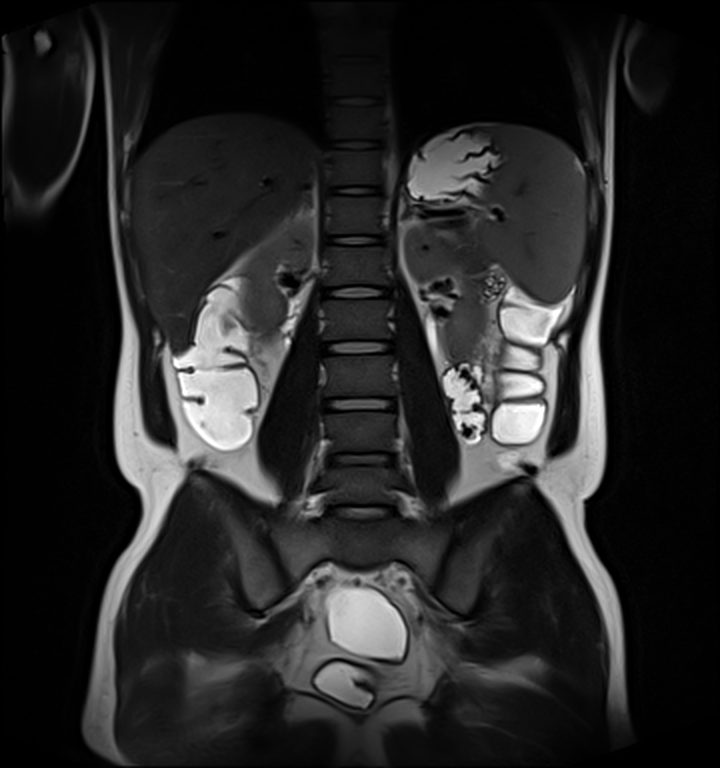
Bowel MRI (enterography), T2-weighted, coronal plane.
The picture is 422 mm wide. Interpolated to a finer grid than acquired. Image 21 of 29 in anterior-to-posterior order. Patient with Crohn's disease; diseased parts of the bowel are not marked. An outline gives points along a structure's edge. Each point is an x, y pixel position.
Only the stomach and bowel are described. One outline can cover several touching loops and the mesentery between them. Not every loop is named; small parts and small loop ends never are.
This slice shows the stomach on the patient's left, the small bowel on the patient's left, the ascending colon on the patient's right, the descending colon on the patient's left, the sigmoid colon and the rectum.
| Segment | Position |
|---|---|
| stomach | outline (454, 126) (485, 128) (503, 154) (503, 165) (477, 203) (412, 201) (404, 191) (410, 154) (430, 136) |
| small bowel | outline (474, 358) (485, 362) (491, 383) (483, 439) (477, 445) (466, 445) (452, 425) (440, 376) (446, 366); outline (492, 268) (499, 268) (505, 274) (505, 287) (493, 301) (484, 301) (480, 286) (482, 278) |
| ascending colon | outline (232, 274) (243, 278) (243, 317) (251, 336) (249, 363) (259, 378) (261, 403) (253, 414) (253, 437) (243, 447) (224, 453) (208, 447) (186, 423) (170, 358) (192, 343) (196, 316) (206, 292) |
| descending colon | outline (508, 286) (517, 286) (538, 304) (563, 306) (563, 313) (551, 339) (541, 348) (543, 363) (539, 373) (545, 380) (547, 400) (543, 431) (533, 443) (518, 449) (507, 465) (500, 465) (502, 448) (490, 439) (488, 420) (494, 407) (494, 358) (502, 339) (496, 308) |
| sigmoid colon | outline (342, 582) (357, 583) (341, 607) (324, 621) (324, 596) (332, 586) |
| rectum | outline (328, 658) (347, 658) (369, 664) (377, 670) (377, 699) (369, 709) (358, 711) (344, 707) (310, 685) (312, 672); outline (358, 582) (379, 588) (403, 612) (411, 640) (405, 663) (376, 663) (330, 643) (326, 620) (342, 607) |